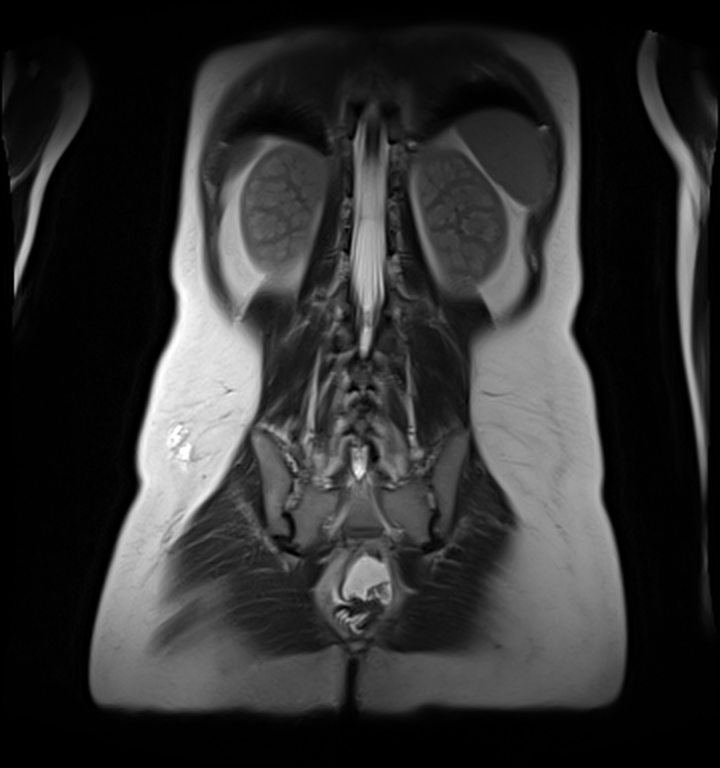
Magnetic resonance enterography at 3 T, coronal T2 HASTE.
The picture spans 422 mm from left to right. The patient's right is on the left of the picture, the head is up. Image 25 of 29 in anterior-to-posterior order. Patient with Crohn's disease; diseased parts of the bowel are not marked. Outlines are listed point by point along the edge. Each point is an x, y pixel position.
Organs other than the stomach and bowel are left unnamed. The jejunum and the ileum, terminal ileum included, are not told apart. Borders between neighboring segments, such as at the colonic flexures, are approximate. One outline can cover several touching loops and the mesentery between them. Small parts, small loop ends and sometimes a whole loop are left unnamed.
The rectum occupies outline (360, 546) (375, 548) (389, 564) (393, 597) (363, 633) (352, 635) (334, 619) (332, 612) (344, 603) (338, 597) (342, 566).